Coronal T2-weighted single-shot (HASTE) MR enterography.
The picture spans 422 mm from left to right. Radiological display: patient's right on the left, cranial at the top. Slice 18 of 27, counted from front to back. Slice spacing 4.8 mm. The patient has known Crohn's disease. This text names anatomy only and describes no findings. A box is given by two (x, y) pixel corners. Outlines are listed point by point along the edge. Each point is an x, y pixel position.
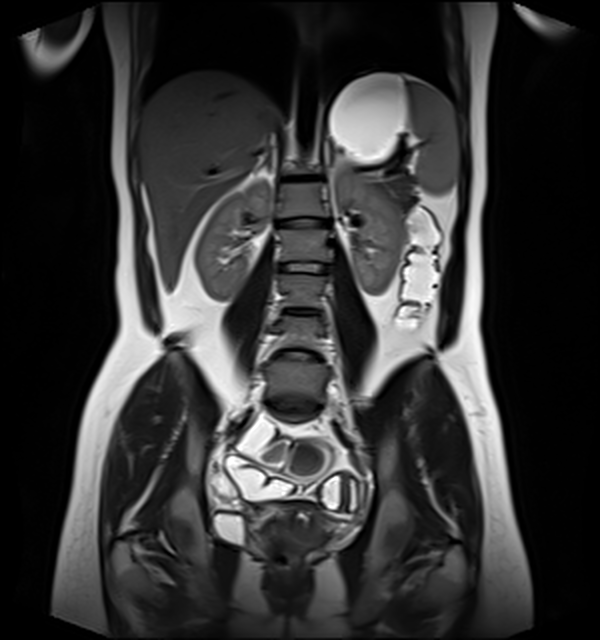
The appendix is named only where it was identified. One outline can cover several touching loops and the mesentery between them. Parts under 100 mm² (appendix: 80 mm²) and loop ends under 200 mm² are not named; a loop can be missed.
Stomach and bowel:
- Stomach: box (326, 70)-(409, 165)
- Small intestine: outline (230, 452) (233, 453) (225, 458) (225, 475) (235, 486) (239, 496) (233, 503) (220, 499) (210, 485) (212, 474) (224, 467) (224, 458)
- Descending colon: box (392, 204)-(443, 329)
- Sigmoid colon: outline (260, 412) (267, 414) (286, 436) (319, 440) (333, 448) (333, 463) (325, 473) (312, 473) (307, 479) (287, 479) (296, 484) (311, 484) (321, 482) (338, 470) (353, 474) (365, 484) (365, 497) (353, 513) (328, 511) (315, 497) (308, 497) (305, 493) (290, 493) (287, 497) (284, 495) (257, 505) (240, 499) (236, 486) (226, 475) (226, 458) (236, 453) (236, 440), not counting the area inside outline (258, 464) (263, 464) (268, 470) (271, 470) (276, 474) (283, 474) (283, 475) (268, 475)